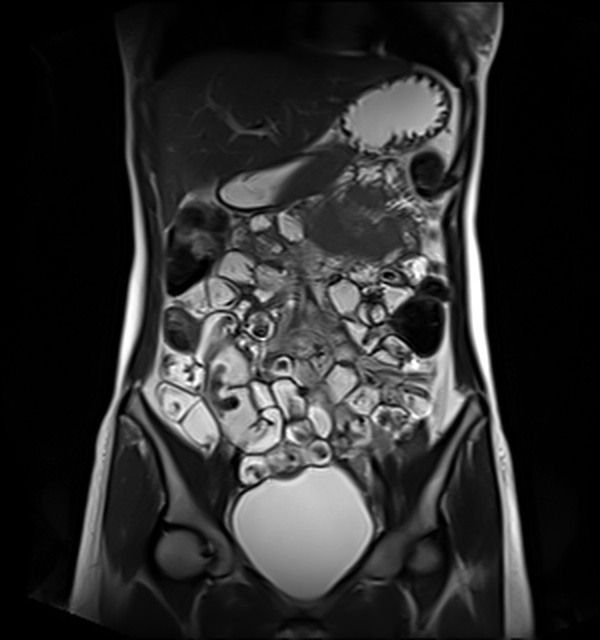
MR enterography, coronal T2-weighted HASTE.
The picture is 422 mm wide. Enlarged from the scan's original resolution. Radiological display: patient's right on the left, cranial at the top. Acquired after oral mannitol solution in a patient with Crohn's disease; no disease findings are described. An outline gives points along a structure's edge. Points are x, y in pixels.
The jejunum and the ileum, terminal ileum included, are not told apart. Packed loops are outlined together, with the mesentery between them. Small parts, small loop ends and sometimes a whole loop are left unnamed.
The slice passes through the stomach on both sides of the midline, the small intestine (jejunum and ileum) on both sides of the midline, the cecum to the right of the midline, the ascending colon to the right of the midline, the transverse colon to the left of the midline, the descending colon to the left of the midline and the sigmoid colon to the left of the midline.
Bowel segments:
- Stomach: outline (300, 152) (313, 152) (315, 157) (299, 168) (279, 194) (273, 207) (255, 211) (234, 211) (216, 199) (216, 186) (220, 180) (240, 170) (281, 166) (288, 158) (293, 158); outline (410, 68) (433, 74) (449, 90) (451, 113) (445, 127) (435, 137) (401, 153) (366, 155) (350, 149) (340, 131) (340, 114) (344, 106) (362, 88)
- Small intestine (jejunum and ileum): outline (378, 160) (397, 162) (405, 174) (407, 189) (419, 202) (425, 216) (421, 226) (421, 253) (429, 260) (425, 277) (395, 308) (387, 320) (387, 329) (416, 358) (433, 362) (435, 377) (429, 388) (433, 413) (417, 420) (415, 433) (409, 441) (396, 441) (387, 433) (378, 431) (357, 457) (332, 457) (325, 465) (302, 465) (287, 479) (266, 477) (255, 485) (242, 485) (236, 475) (239, 451) (234, 451) (224, 441) (213, 453) (202, 453) (160, 407) (156, 386) (162, 381) (158, 377) (158, 364) (162, 361) (164, 344) (176, 354) (193, 356) (202, 343) (202, 322) (191, 311) (179, 305) (170, 305) (166, 309) (166, 304) (175, 302) (206, 276) (216, 273) (216, 266) (226, 255) (232, 224) (242, 216) (282, 208) (303, 208) (311, 212) (320, 202) (329, 200) (333, 204) (333, 215) (352, 230) (365, 232) (379, 226) (384, 215) (379, 209) (352, 201) (349, 197) (342, 199) (336, 193) (338, 176) (346, 164), not counting the area inside outline (306, 234) (312, 244) (328, 254) (359, 256) (325, 286) (325, 297) (339, 316) (341, 335) (347, 341) (338, 341) (332, 349) (330, 342) (317, 331) (294, 329) (281, 338) (277, 349) (272, 349) (270, 340) (276, 335) (282, 317) (276, 296) (286, 275) (286, 270) (272, 260) (280, 257) (286, 244) (297, 244)
- Cecum: outline (170, 306) (191, 312) (201, 322) (201, 343) (195, 351) (184, 353) (162, 341) (162, 314)
- Ascending colon: outline (192, 200) (215, 200) (225, 208) (231, 214) (231, 233) (225, 251) (203, 277) (181, 295) (170, 297) (164, 283) (166, 244) (178, 212)
- Transverse colon: outline (426, 276) (439, 278) (445, 284) (447, 299) (441, 302) (443, 331) (439, 351) (433, 357) (416, 357) (388, 329) (388, 320) (406, 298) (416, 293); outline (432, 176) (441, 180) (441, 195) (433, 204) (437, 213) (428, 217) (424, 208) (430, 202) (414, 193) (414, 184) (418, 180) (427, 182)
- Descending colon: outline (418, 152) (441, 154) (445, 160) (445, 173) (432, 175) (427, 181) (418, 179) (412, 183) (408, 162)
- Sigmoid colon: outline (346, 456) (347, 459) (359, 470) (359, 473) (361, 474) (361, 479) (359, 481) (350, 477) (348, 470) (340, 463); outline (418, 420) (429, 420) (427, 422) (429, 439) (425, 447) (417, 453) (398, 451) (396, 442) (400, 440) (409, 442) (416, 433)